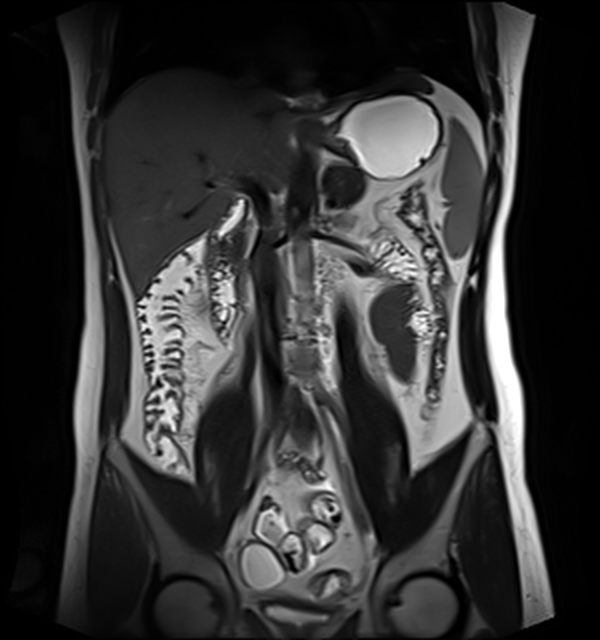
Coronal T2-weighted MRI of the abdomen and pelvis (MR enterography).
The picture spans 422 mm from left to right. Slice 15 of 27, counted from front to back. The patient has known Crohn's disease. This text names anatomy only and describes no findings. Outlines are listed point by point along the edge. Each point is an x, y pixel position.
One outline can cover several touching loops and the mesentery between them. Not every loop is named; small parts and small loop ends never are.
The slice passes through the stomach to the left of the midline, the duodenum to the right of the midline, the small intestine on both sides of the midline, the cecum to the right of the midline, the ascending colon to the right of the midline, the descending colon to the left of the midline and the sigmoid colon.
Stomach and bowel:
- Stomach: outline 390,92 411,92 431,100 443,120 443,137 435,155 415,173 403,179 380,181 366,175 356,165 348,148 334,137 334,132 338,118 354,102
- Duodenum: outline 238,196 245,196 249,200 249,215 243,225 233,230 229,243 217,248 218,252 227,250 231,254 239,272 241,301 247,308 241,324 239,343 235,349 228,349 220,343 210,323 204,256 212,245 208,232 222,219 228,206
- Small intestine: outline 280,448 295,450 308,460 319,462 335,488 343,519 335,532 335,541 319,556 315,569 297,575 288,573 281,583 265,591 256,591 238,577 234,558 244,544 254,539 252,522 260,500 271,496 285,512 291,529 295,530 296,522 308,513 304,500 314,489 297,469 280,467 276,463; outline 382,228 399,238 415,256 419,266 417,287 435,318 433,343 417,352 415,375 409,383 402,383 394,377 386,348 374,337 370,325 370,304 386,280 368,255 368,240
- Cecum: outline 150,422 161,424 171,432 173,439 183,450 185,459 175,469 164,469 146,449 142,434
- Ascending colon: outline 202,232 209,234 211,245 203,256 203,265 197,270 191,289 177,306 179,323 185,330 181,346 181,369 185,376 183,419 175,433 155,421 144,427 142,400 148,391 148,380 142,365 134,302 146,291 160,268
- Descending colon: outline 412,180 419,180 423,184 421,193 427,202 429,223 453,278 453,289 447,302 449,339 445,352 445,375 439,388 441,399 429,419 422,419 420,410 426,403 424,392 436,337 436,312 428,287 428,266 422,257 422,242 396,215 398,208 404,203 400,194
- Sigmoid colon: outline 320,570 345,570 349,574 347,593 327,603 310,601 304,591 306,582